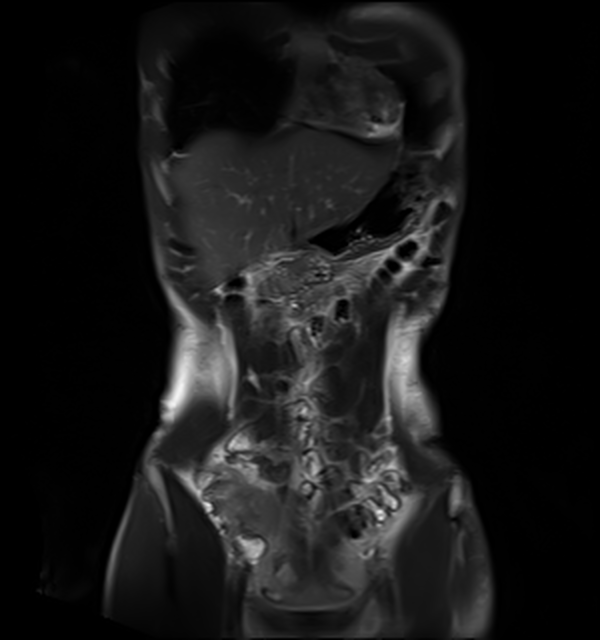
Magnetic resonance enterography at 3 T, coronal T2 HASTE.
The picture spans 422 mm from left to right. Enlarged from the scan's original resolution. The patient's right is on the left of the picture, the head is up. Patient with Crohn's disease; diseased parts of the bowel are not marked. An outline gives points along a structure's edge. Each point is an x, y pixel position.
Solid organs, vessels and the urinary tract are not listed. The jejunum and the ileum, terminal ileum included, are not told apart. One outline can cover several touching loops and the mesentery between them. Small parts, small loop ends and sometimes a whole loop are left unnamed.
Seen on this image: the stomach, the small intestine on both sides, the cecum on the right side, the transverse colon on both sides and the sigmoid colon.
Gastrointestinal tract on this slice:
- Stomach: outline 422,154 433,154 443,164 445,181 439,193 427,200 425,213 409,237 387,249 370,251 349,261 334,261 325,253 312,251 304,245 304,238 316,230 355,216 394,168
- Small intestine: outline 332,344 339,350 339,357 333,365 339,368 341,387 346,392 361,394 368,386 377,386 381,390 381,419 391,428 391,441 383,449 389,450 393,469 387,472 383,483 366,487 363,497 338,503 325,515 318,515 316,508 319,503 302,505 296,495 304,479 296,462 304,448 295,443 282,443 274,427 265,439 254,443 251,448 252,456 265,456 274,464 283,462 291,466 291,485 281,500 281,515 273,537 266,541 261,535 250,535 227,515 216,519 214,506 209,501 202,503 202,496 204,488 216,479 212,470 216,466 228,465 222,463 222,458 224,444 236,429 234,416 238,413 240,372 247,374 252,384 257,384 258,370 291,370 297,364 283,401 303,398 311,406 311,413 319,416 320,410 310,399 308,386 330,365 324,361 320,350 327,350; outline 268,308 279,310 277,331 283,334 281,345 248,335 248,330 256,325 258,318; outline 306,254 321,254 335,266 333,281 320,285 315,293 341,286 341,297 345,299 336,297 337,301 334,299 327,307 316,309 313,315 296,319 283,303 260,295 258,286 278,273 274,269 278,260 299,260
- Cecum: outline 200,470 211,472 215,478 203,488 203,493 196,489 196,474; outline 224,518 229,518 250,536 261,536 269,544 269,551 259,565 255,561 248,563 234,547 226,530 220,525
- Transverse colon: outline 406,238 413,238 419,244 415,257 411,261 404,261 401,271 393,281 389,285 382,285 373,303 361,315 355,316 353,335 345,345 334,341 327,349 312,347 307,361 294,363 291,369 250,369 247,373 240,371 240,352 234,341 234,330 231,325 222,321 222,304 228,295 222,291 224,280 234,276 245,278 243,291 233,295 241,296 247,304 247,335 265,340 274,346 281,346 288,341 286,332 292,326 303,328 304,320 314,314 325,314 333,322 338,300 349,302 352,296 363,298 370,282 376,277 376,270 382,267 386,258 394,255 396,244
- Sigmoid colon: outline 396,466 407,472 411,484 407,493 399,494 399,509 392,511 379,527 372,527 365,537 348,537 337,550 333,577 329,581 320,581 316,577 316,544 324,524 332,519 334,512 348,504 357,504 372,488 383,484 388,472